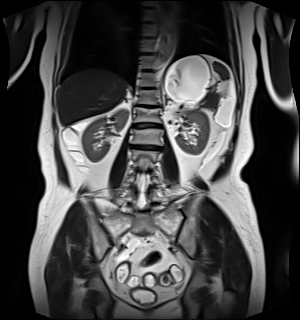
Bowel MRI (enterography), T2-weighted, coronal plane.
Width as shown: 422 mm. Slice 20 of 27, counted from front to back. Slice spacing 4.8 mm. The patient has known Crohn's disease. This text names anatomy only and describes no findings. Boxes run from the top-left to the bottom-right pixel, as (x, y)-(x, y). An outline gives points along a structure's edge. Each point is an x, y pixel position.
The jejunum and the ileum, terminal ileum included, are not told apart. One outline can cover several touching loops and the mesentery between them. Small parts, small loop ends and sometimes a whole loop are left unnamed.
Seen on this image: the stomach to the left of the midline, the small intestine, the ascending colon to the right of the midline, the descending colon to the left of the midline, the sigmoid colon on both sides of the midline and the rectum.
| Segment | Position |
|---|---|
| stomach | box (163, 55)-(211, 107) |
| small intestine | outline (134, 237) (140, 239) (141, 243) (136, 246) (132, 253) (117, 266) (116, 258) (126, 246) (129, 239) |
| ascending colon | outline (79, 121) (85, 121) (87, 123) (79, 136) (79, 150) (84, 157) (84, 164) (87, 168) (87, 170) (84, 172) (79, 170) (77, 164) (69, 154) (61, 137) (63, 128) |
| descending colon | outline (230, 91) (233, 91) (236, 96) (236, 103) (232, 114) (232, 123) (226, 129) (226, 137) (218, 153) (201, 166) (200, 164) (203, 156) (211, 145) (215, 134) (221, 129) (221, 127) (213, 120) (213, 114) (219, 105) (220, 99) |
| sigmoid colon | outline (125, 260) (131, 263) (129, 274) (137, 275) (140, 278) (147, 272) (155, 273) (158, 275) (167, 270) (169, 266) (172, 264) (178, 265) (183, 270) (184, 277) (181, 281) (168, 286) (162, 286) (158, 284) (151, 287) (143, 284) (129, 286) (124, 282) (119, 282) (115, 276) (115, 268) (118, 267); box (140, 250)-(162, 266) |
| rectum | box (129, 286)-(157, 305) |